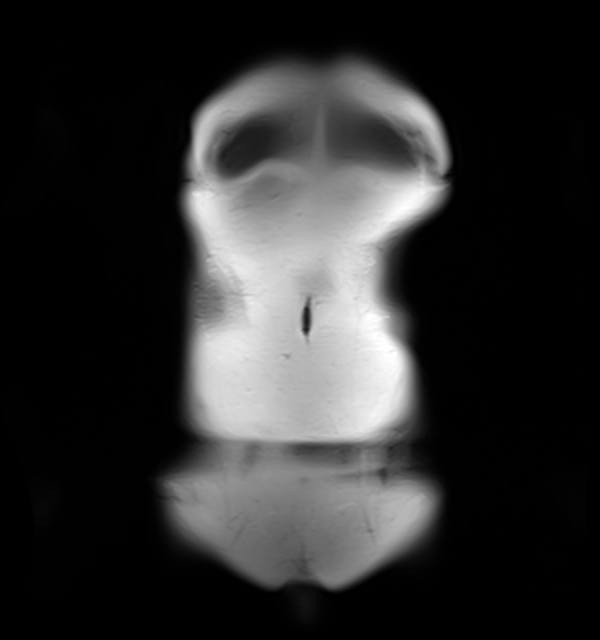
Bowel MRI (enterography), T2-weighted, coronal plane.
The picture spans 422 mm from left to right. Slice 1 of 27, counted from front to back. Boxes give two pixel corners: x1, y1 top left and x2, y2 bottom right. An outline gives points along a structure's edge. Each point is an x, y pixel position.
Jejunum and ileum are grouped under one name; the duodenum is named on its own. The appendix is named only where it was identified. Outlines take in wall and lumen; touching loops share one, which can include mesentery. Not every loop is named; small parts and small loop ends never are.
No stomach, small bowel, colon or rectum is identified on this slice.